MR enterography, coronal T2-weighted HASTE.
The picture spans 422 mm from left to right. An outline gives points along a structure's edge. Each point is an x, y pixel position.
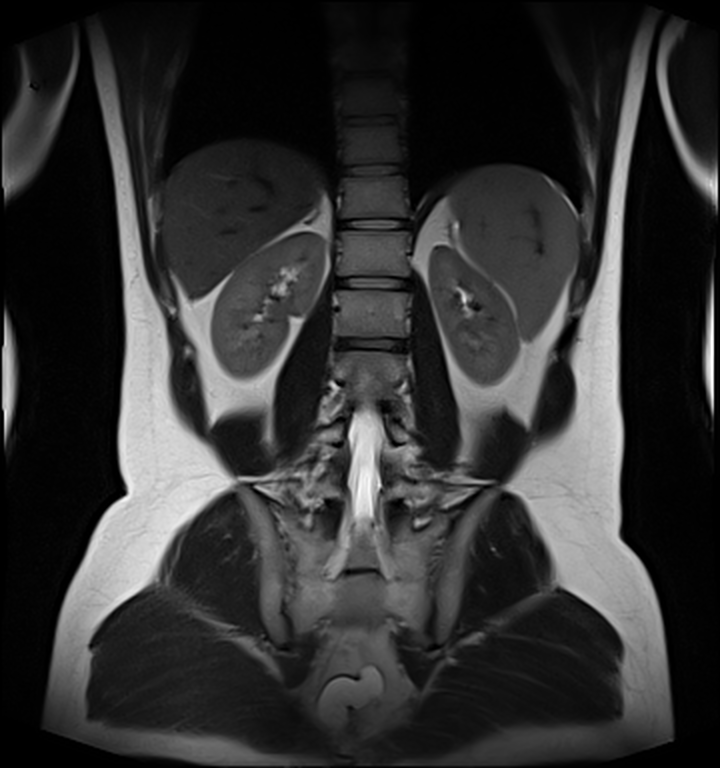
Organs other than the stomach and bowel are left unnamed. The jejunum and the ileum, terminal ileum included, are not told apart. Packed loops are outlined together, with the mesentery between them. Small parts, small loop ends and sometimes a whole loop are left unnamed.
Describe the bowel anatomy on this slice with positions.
The slice passes through the rectum.
The rectum lies at outline 368,664 375,664 383,672 385,689 381,697 360,709 345,727 334,729 322,723 316,715 316,698 322,686 336,674 357,674.